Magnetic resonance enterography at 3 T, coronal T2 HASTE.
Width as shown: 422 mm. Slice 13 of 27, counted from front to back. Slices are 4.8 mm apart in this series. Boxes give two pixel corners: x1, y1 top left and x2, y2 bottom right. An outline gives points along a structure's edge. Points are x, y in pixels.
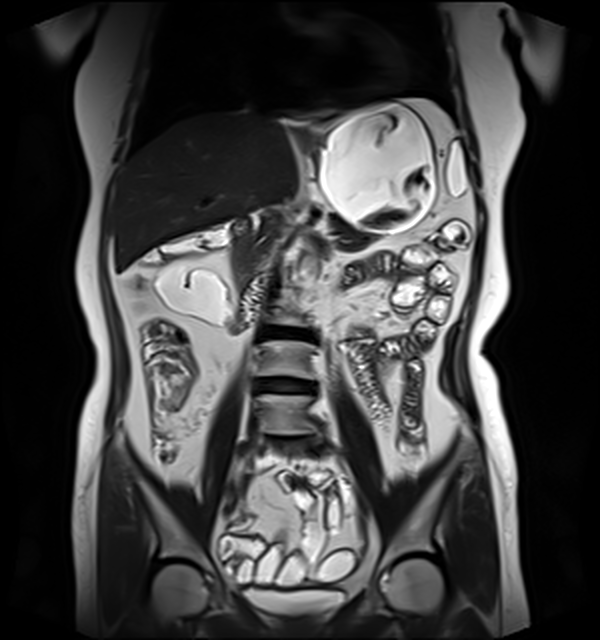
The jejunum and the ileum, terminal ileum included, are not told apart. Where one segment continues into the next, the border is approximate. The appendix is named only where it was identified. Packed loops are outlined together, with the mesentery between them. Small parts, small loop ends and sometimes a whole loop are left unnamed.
Gastrointestinal tract on this slice:
- Stomach: box x1=314 y1=102 x2=437 y2=235
- Duodenum: box x1=230 y1=216 x2=253 y2=259; box x1=230 y1=270 x2=269 y2=335; box x1=340 y1=264 x2=363 y2=287
- Small intestine: outline 284,468 298,474 329,468 334,474 347,478 351,493 343,500 341,527 335,535 329,536 301,583 289,587 236,583 224,571 218,557 218,538 232,520 250,514 255,516 247,533 257,532 268,542 283,534 286,552 291,552 300,543 300,512 274,479 276,472; box x1=254 y1=456 x2=273 y2=471; outline 424,238 434,250 443,252 441,259 457,274 457,285 449,317 437,330 433,347 423,354 425,373 421,419 425,433 423,439 418,439 398,429 396,423 398,400 404,387 404,362 392,363 379,380 393,413 385,423 376,423 370,417 368,404 360,395 350,366 338,353 336,344 346,337 350,324 373,328 381,340 407,332 414,320 422,315 418,307 409,317 398,317 388,303 390,284 383,279 351,289 340,286 351,288 364,279 364,270 348,262 376,250 399,252 404,246 419,244
- Cecum: outline 192,386 191,395 185,405 157,422 160,430 165,430 175,438 175,447 179,452 177,461 163,467 154,467 150,463 150,418 146,392 157,390 183,394
- Ascending colon: outline 190,236 199,236 205,249 203,251 184,251 168,259 163,265 138,265 136,263 138,256 141,256 146,250 151,250 156,244 177,242; box x1=138 y1=318 x2=199 y2=393
- Transverse colon: box x1=152 y1=258 x2=233 y2=327; box x1=200 y1=226 x2=231 y2=247
- Descending colon: box x1=426 y1=218 x2=473 y2=251; box x1=444 y1=136 x2=467 y2=197
- Sigmoid colon: box x1=316 y1=546 x2=361 y2=581; outline 398,430 418,440 425,440 429,444 429,451 419,461 408,459 394,445 394,434